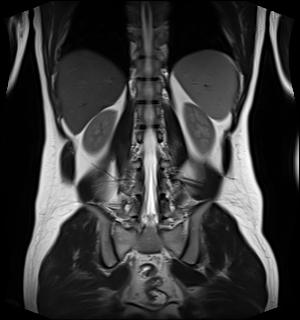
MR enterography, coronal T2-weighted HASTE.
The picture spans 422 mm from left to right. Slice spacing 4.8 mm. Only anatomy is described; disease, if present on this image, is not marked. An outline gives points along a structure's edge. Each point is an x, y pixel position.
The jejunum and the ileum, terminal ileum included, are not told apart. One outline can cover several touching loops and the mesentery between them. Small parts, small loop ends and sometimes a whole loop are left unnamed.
The slice passes through the sigmoid colon and the rectum.
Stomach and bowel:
- Sigmoid colon: outline (144, 263) (152, 264) (157, 270) (156, 272) (147, 277) (141, 277) (138, 274) (138, 271) (139, 267)
- Rectum: outline (153, 277) (160, 277) (162, 279) (162, 284) (158, 286) (157, 288) (165, 292) (168, 296) (166, 302) (159, 306) (151, 306) (146, 304) (148, 298) (145, 292) (145, 282)